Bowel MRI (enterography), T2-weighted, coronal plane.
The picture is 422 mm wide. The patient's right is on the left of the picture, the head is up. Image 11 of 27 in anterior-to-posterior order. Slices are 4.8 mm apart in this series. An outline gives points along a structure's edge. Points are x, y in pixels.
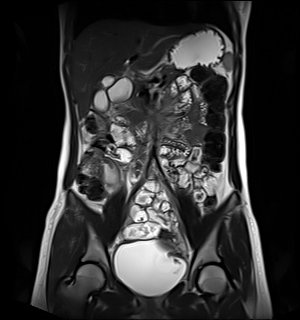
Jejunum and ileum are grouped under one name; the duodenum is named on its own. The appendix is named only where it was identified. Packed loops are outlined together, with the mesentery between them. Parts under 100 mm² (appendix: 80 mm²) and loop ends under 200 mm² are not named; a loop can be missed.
This slice shows the stomach on the left side, the duodenum, the jejunum/ileum on both sides, the cecum on the right side, the ascending colon on the right side, the transverse colon on the left side, the descending colon on the left side and the sigmoid colon.
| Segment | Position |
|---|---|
| stomach | outline (205, 27) (215, 29) (224, 40) (225, 48) (221, 61) (214, 67) (196, 65) (185, 70) (176, 69) (168, 61) (168, 50) (182, 36) |
| duodenum | outline (124, 76) (130, 78) (132, 81) (132, 93) (121, 103) (112, 103) (107, 98) (106, 89) (115, 80); outline (143, 120) (148, 121) (149, 128) (145, 141) (138, 144) (137, 136) (133, 131) (134, 128) |
| jejunum/ileum | outline (116, 115) (120, 115) (129, 121) (129, 130) (136, 137) (137, 144) (131, 152) (133, 158) (129, 163) (123, 164) (115, 162) (121, 172) (121, 186) (113, 194) (107, 196) (104, 194) (103, 190) (103, 158) (105, 156) (105, 149) (108, 143) (114, 140) (108, 128); outline (150, 175) (153, 175) (155, 180) (165, 191) (170, 207) (177, 218) (179, 231) (187, 248) (186, 259) (184, 258) (181, 253) (178, 254) (176, 252) (176, 247) (180, 240) (177, 237) (177, 235) (174, 232) (173, 233) (167, 227) (161, 228) (158, 231) (158, 235) (150, 239) (131, 240) (125, 239) (122, 235) (123, 228) (134, 222) (129, 216) (130, 201) (133, 197) (135, 197) (136, 193); outline (146, 141) (149, 142) (148, 155) (141, 170) (140, 177) (133, 184) (130, 182) (130, 171) (131, 168) (137, 162) (137, 157) (140, 148); outline (182, 74) (189, 75) (193, 82) (201, 87) (200, 92) (206, 106) (204, 118) (207, 123) (206, 130) (202, 137) (202, 161) (215, 173) (221, 174) (217, 180) (215, 194) (213, 196) (206, 196) (202, 206) (197, 204) (189, 189) (178, 187) (174, 190) (170, 186) (172, 182) (165, 176) (162, 166) (158, 161) (159, 149) (162, 145) (161, 141) (164, 138) (171, 140) (177, 138) (178, 134) (172, 134) (169, 129) (174, 121) (180, 118) (181, 116) (176, 116) (174, 114) (172, 102) (174, 97) (166, 92) (159, 101) (159, 110) (157, 110) (155, 107) (155, 103) (158, 101) (158, 94) (166, 88) (171, 81) |
| cecum | outline (102, 159) (101, 183) (103, 196) (99, 200) (90, 200) (85, 194) (79, 192) (79, 185) (76, 182) (75, 177) (79, 173) (81, 160) (91, 161) |
| ascending colon | outline (90, 109) (98, 112) (105, 119) (107, 123) (106, 138) (108, 142) (101, 159) (83, 160) (80, 157) (82, 151) (80, 125) (84, 121) (84, 117) |
| transverse colon | outline (224, 87) (227, 89) (224, 108) (224, 127) (226, 133) (225, 152) (220, 163) (221, 170) (219, 172) (215, 172) (203, 161) (203, 137) (208, 127) (208, 123) (205, 118) (207, 106) (203, 93) (208, 90) |
| descending colon | outline (196, 66) (205, 66) (213, 68) (216, 73) (220, 73) (226, 78) (228, 86) (208, 89) (202, 93) (202, 87) (195, 83) (190, 75) (191, 69) |
| sigmoid colon | outline (161, 229) (167, 229) (175, 235) (175, 238) (170, 239) (160, 237) (159, 231); outline (216, 194) (215, 207) (207, 213) (205, 213) (203, 209) (205, 205) (204, 201) (206, 197) (213, 197) |